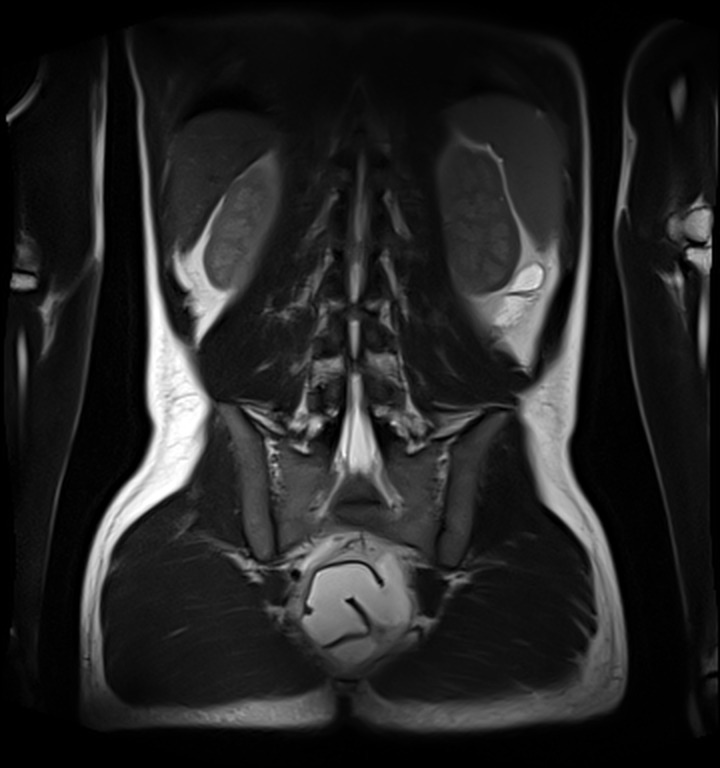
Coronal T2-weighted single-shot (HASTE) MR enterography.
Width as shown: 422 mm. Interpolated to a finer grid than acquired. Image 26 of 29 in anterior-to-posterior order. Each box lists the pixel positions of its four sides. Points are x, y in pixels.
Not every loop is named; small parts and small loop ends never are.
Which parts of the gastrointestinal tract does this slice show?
Seen on this image: the descending colon on the patient's left, the sigmoid colon and the rectum.
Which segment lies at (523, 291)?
Descending colon.
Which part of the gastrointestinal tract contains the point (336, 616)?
Rectum.
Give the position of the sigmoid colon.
Box left=372, top=554, right=411, bottom=631.